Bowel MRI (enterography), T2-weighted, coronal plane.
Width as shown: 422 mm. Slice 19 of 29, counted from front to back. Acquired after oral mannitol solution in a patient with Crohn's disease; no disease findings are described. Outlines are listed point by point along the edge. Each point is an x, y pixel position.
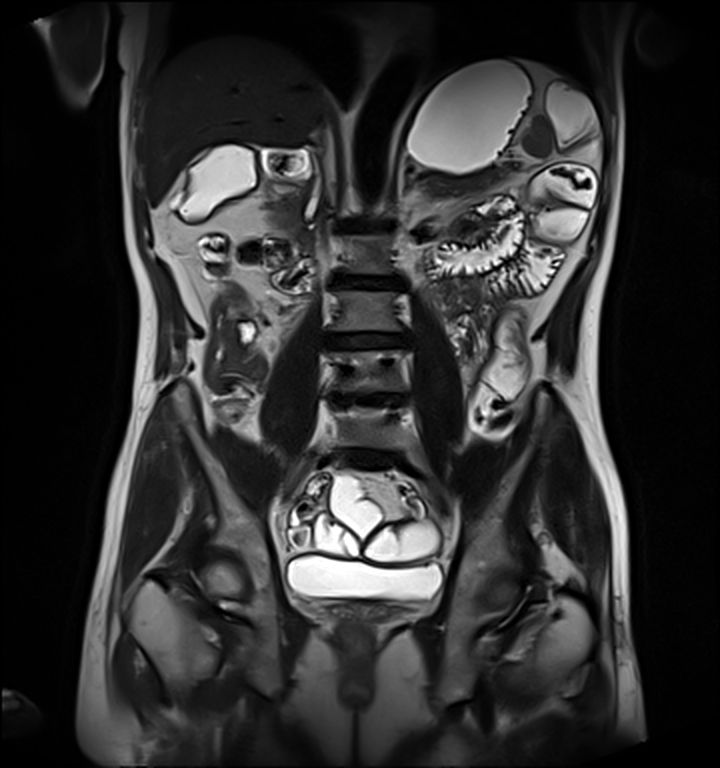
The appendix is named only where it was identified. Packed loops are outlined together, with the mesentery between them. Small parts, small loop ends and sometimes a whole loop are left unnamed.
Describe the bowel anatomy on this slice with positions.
This slice shows the stomach on the patient's left, the duodenum on the patient's right, the small intestine on both sides of the midline, the cecum on the patient's right, the ascending colon on the patient's right, the transverse colon on the patient's right, the descending colon on the patient's left, the sigmoid colon and the rectum.
The stomach occupies outline (486, 56) (517, 60) (535, 86) (531, 107) (515, 130) (511, 145) (493, 165) (469, 175) (448, 175) (422, 167) (406, 153) (402, 141) (414, 106) (438, 78).
The duodenum lies in 2 separate regions: outline (266, 146) (307, 146) (315, 164) (313, 181) (291, 195) (272, 197) (260, 161) (260, 150); outline (306, 256) (313, 256) (319, 262) (315, 274) (317, 285) (311, 291) (280, 293) (270, 285) (270, 276) (276, 270) (291, 268).
The small intestine appears in 5 parts: outline (208, 232) (223, 232) (232, 246) (262, 236) (287, 242) (293, 250) (291, 265) (276, 269) (268, 281) (268, 272) (263, 267) (240, 265) (232, 257) (229, 271) (223, 277) (206, 279) (204, 262) (198, 253) (198, 240); outline (234, 382) (245, 384) (255, 394) (255, 405) (244, 411) (237, 421) (214, 413) (208, 407) (208, 400) (214, 394) (227, 394); outline (244, 308) (259, 326) (259, 335) (253, 344) (259, 353) (242, 357) (244, 348) (232, 335) (232, 320); outline (318, 472) (329, 474) (323, 509) (359, 542) (359, 557) (334, 557) (317, 551) (294, 553) (288, 549) (288, 512) (306, 482); outline (506, 190) (517, 192) (521, 205) (531, 212) (527, 222) (529, 235) (540, 244) (563, 248) (565, 261) (541, 295) (514, 299) (513, 305) (504, 307) (493, 318) (485, 357) (466, 365) (456, 357) (444, 320) (432, 303) (422, 256) (446, 237) (448, 224) (460, 212).
Cecum: outline (224, 328) (231, 330) (244, 356) (261, 354) (267, 371) (263, 379) (258, 375) (250, 383) (240, 377) (227, 388) (227, 393) (214, 393) (204, 385) (204, 354) (210, 349) (212, 336).
The ascending colon appears in 2 parts: outline (226, 142) (247, 144) (259, 150) (261, 181) (247, 197) (218, 195) (184, 179) (186, 168) (196, 158); outline (230, 284) (237, 284) (245, 292) (247, 307) (230, 309) (227, 317) (231, 329) (224, 327) (212, 335) (210, 306).
The transverse colon lies at outline (184, 180) (218, 196) (243, 196) (243, 199) (224, 205) (205, 223) (186, 225) (170, 211) (172, 208) (168, 203) (172, 194) (184, 185).
The descending colon appears in 2 parts: outline (506, 310) (525, 316) (525, 345) (531, 365) (523, 391) (507, 404) (513, 429) (499, 441) (492, 441) (472, 429) (468, 400) (474, 374) (490, 347) (490, 326); outline (552, 80) (565, 80) (595, 100) (603, 132) (599, 161) (593, 166) (599, 178) (599, 195) (583, 233) (569, 247) (540, 243) (530, 235) (534, 206) (528, 201) (526, 184) (538, 170) (562, 159) (556, 153) (554, 132) (544, 111) (544, 90).
The sigmoid colon lies at outline (336, 472) (355, 474) (365, 491) (379, 502) (386, 520) (433, 518) (443, 534) (441, 555) (401, 567) (366, 561) (356, 536) (328, 513) (326, 496) (330, 478).
Rectum: outline (340, 622) (353, 622) (369, 630) (373, 634) (373, 645) (357, 655) (342, 649) (334, 633).